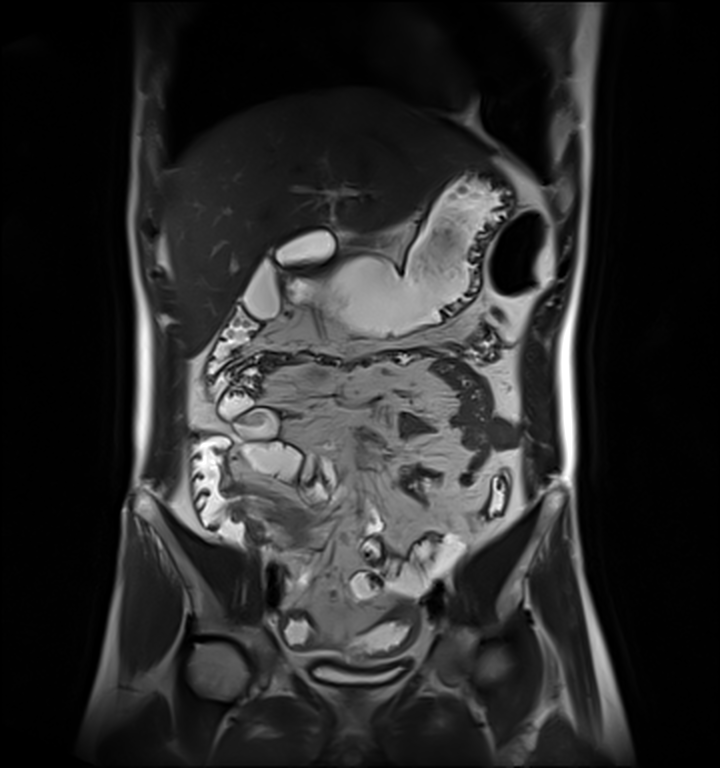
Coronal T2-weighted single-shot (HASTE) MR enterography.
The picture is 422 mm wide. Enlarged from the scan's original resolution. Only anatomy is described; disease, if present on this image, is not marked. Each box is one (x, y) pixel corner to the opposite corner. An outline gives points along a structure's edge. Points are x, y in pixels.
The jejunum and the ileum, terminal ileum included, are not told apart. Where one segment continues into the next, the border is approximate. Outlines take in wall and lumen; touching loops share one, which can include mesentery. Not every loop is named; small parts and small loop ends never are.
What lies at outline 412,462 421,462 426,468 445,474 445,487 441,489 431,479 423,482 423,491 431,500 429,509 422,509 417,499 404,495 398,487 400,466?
Sigmoid colon.
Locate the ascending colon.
Box (188, 430) to (233, 531).
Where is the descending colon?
Box (478, 468) to (513, 523).
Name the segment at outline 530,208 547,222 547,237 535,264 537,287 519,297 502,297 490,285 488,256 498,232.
Transverse colon.
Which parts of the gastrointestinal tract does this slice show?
This slice shows the stomach on both sides of the midline, the small intestine (jejunum and ileum) on both sides of the midline, the cecum on the patient's right, the ascending colon on the patient's right, the transverse colon on both sides of the midline, the descending colon on the patient's left and the sigmoid colon on the patient's left.